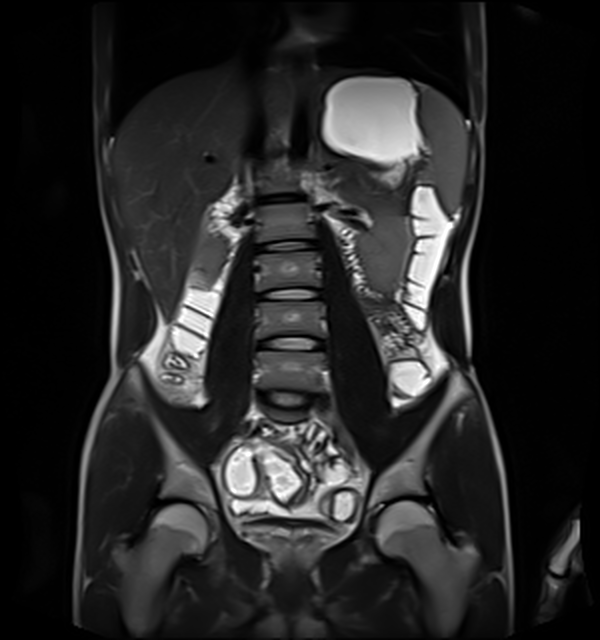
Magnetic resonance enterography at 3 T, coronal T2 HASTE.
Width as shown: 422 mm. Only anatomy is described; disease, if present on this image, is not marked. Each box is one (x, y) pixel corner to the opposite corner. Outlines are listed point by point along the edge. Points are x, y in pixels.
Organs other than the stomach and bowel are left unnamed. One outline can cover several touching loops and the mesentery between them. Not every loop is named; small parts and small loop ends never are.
The slice passes through the stomach on the patient's left, the duodenum on the patient's right, the small bowel on both sides of the midline, the cecum on the patient's right, the ascending colon on the patient's right, the descending colon on the patient's left and the sigmoid colon on both sides of the midline.
{"stomach": "box (318, 74) to (427, 189)", "duodenum": "outline 234,182 241,188 243,201 235,210 231,223 239,230 241,239 237,244 235,257 228,259 226,240 219,235 212,235 206,229 206,210", "small bowel": "box (230, 498) to (277, 515); outline 308,420 319,422 331,434 353,468 345,483 327,491 314,491 310,487 310,474 302,469 296,457 300,452 295,443 266,439 258,433 262,424 287,426; outline 340,234 355,234 355,253 367,283 374,290 388,294 398,290 401,292 399,303 403,315 416,332 425,332 417,347 408,345 393,359 384,355 378,332 368,319 364,304 352,285 350,272 346,269", "cecum": "box (158, 350) to (189, 387)", "ascending colon": "box (168, 282) to (223, 363)", "descending colon": "box (386, 346) to (431, 399); box (404, 184) to (455, 331)", "sigmoid colon": "box (222, 442) to (305, 507); box (318, 486) to (359, 523); outline 388,388 393,390 394,394 413,401 401,407 394,407 390,403 390,390"}